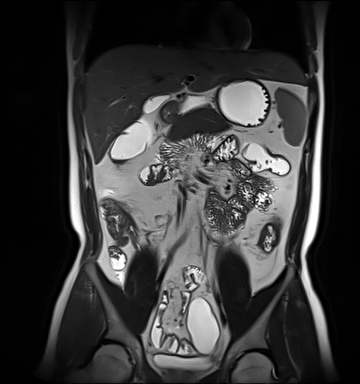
Coronal T2-weighted single-shot (HASTE) MR enterography.
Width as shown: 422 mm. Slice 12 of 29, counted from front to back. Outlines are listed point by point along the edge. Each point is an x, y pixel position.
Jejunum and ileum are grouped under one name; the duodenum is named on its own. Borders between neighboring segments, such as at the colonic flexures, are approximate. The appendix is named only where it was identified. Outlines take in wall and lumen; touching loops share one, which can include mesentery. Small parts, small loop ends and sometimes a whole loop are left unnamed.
Seen on this image: the stomach, the small intestine (jejunum and ileum) on both sides, the cecum on the right side, the ascending colon on the right side, the transverse colon on both sides, the descending colon on the left side and the sigmoid colon.
The stomach lies in 2 separate regions: outline (189, 94) (205, 96) (209, 99) (209, 103) (186, 112) (174, 122) (164, 122) (159, 116) (161, 106) (171, 99) (181, 101); outline (235, 79) (254, 79) (262, 83) (267, 89) (270, 107) (261, 125) (255, 127) (236, 125) (228, 121) (218, 110) (214, 101) (217, 89).
Small intestine (jejunum and ileum), 5 separate parts: outline (109, 197) (117, 201) (122, 201) (130, 207) (130, 215) (137, 227) (138, 243) (141, 247) (140, 250) (132, 244) (129, 236) (123, 236) (123, 230) (120, 227) (107, 219) (108, 209) (105, 207) (105, 202) (112, 199); outline (116, 243) (118, 248) (124, 246) (121, 249) (127, 257) (126, 264) (123, 269) (124, 278) (122, 280) (120, 280) (116, 276) (116, 272) (111, 267) (110, 257) (107, 253) (108, 248) (115, 245); outline (197, 134) (205, 136) (235, 135) (239, 141) (238, 152) (235, 157) (245, 164) (248, 164) (254, 171) (258, 171) (260, 175) (270, 179) (277, 187) (272, 193) (273, 202) (268, 208) (265, 211) (252, 208) (246, 215) (243, 227) (240, 228) (233, 236) (223, 234) (215, 238) (212, 237) (204, 211) (204, 204) (209, 189) (215, 189) (225, 199) (236, 192) (236, 185) (239, 180) (229, 168) (227, 162) (216, 162) (207, 152) (193, 148) (180, 155) (178, 164) (180, 172) (170, 180) (149, 186) (144, 185) (138, 178) (139, 171) (144, 166) (155, 162) (155, 153) (164, 140) (178, 142); outline (164, 291) (167, 293) (168, 303) (161, 316) (161, 326) (165, 333) (173, 333) (179, 339) (187, 340) (194, 350) (193, 354) (186, 356) (170, 354) (155, 348) (150, 342) (150, 328); outline (188, 265) (195, 265) (201, 268) (205, 272) (206, 280) (191, 293) (186, 312) (181, 315) (181, 291) (185, 289) (182, 269).
The cecum occupies outline (107, 221) (109, 223) (114, 223) (120, 228) (122, 230) (123, 237) (130, 238) (126, 245) (122, 245) (120, 247) (117, 246) (117, 243) (109, 233).
The ascending colon appears in 2 parts: outline (104, 197) (108, 197) (111, 199) (107, 199) (104, 202) (104, 207) (107, 209) (106, 218) (101, 217) (101, 212) (99, 210) (101, 205) (98, 202) (99, 198); outline (123, 132) (140, 137) (145, 147) (139, 155) (119, 165) (110, 161) (106, 152) (115, 136).
Transverse colon, 2 separate parts: outline (137, 119) (146, 119) (154, 123) (156, 127) (155, 137) (150, 144) (146, 146) (145, 149) (144, 141) (140, 136) (126, 131) (121, 132); outline (252, 141) (264, 145) (271, 151) (272, 153) (269, 155) (267, 167) (271, 172) (269, 170) (254, 170) (242, 156) (241, 152) (244, 144).
Descending colon, 2 separate parts: outline (271, 215) (278, 215) (281, 218) (282, 234) (276, 248) (270, 253) (266, 253) (259, 247) (258, 239) (262, 227) (267, 222) (271, 221); outline (271, 154) (282, 154) (291, 162) (291, 168) (287, 174) (276, 175) (268, 168).
The sigmoid colon is seen at outline (196, 297) (202, 297) (210, 304) (220, 329) (216, 346) (209, 354) (199, 353) (193, 348) (186, 328) (185, 319) (188, 306).